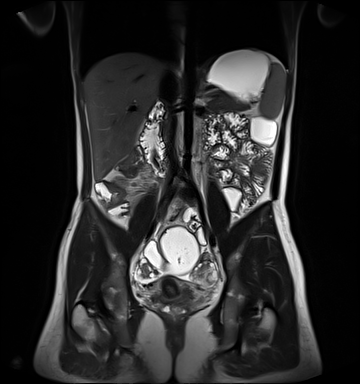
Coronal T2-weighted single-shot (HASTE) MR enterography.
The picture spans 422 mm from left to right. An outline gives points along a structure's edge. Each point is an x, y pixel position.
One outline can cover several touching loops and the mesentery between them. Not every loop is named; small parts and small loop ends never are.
The slice passes through the stomach on the left side, the duodenum, the small intestine on both sides, the cecum on the right side, the ascending colon on the right side, the descending colon on the left side, the sigmoid colon and the rectum.
The stomach lies at outline (239, 48) (261, 50) (271, 60) (270, 74) (261, 96) (255, 102) (243, 103) (237, 101) (217, 87) (205, 81) (206, 70) (217, 56) (226, 51).
The duodenum is seen at outline (157, 100) (160, 100) (165, 108) (164, 116) (160, 123) (167, 161) (166, 173) (163, 178) (157, 177) (152, 167) (145, 161) (138, 140) (147, 114).
Small intestine, 3 separate parts: outline (151, 239) (156, 241) (158, 251) (163, 260) (161, 267) (162, 270) (154, 268) (144, 259) (143, 248); outline (188, 207) (193, 208) (197, 212) (207, 241) (208, 257) (212, 260) (212, 261) (201, 262) (194, 268) (207, 255) (201, 252) (201, 245) (197, 236) (182, 220) (182, 213); outline (226, 112) (246, 116) (249, 119) (249, 139) (258, 146) (267, 148) (271, 153) (271, 163) (262, 194) (238, 217) (234, 217) (232, 214) (241, 213) (241, 203) (244, 198) (243, 191) (236, 186) (221, 184) (218, 181) (209, 162) (208, 154) (204, 150) (207, 126) (216, 114).
Cecum: outline (125, 198) (124, 199) (129, 203) (129, 209) (120, 219) (114, 218) (103, 206) (108, 203) (116, 202).
Ascending colon: outline (136, 145) (140, 146) (143, 157) (141, 167) (136, 169) (137, 176) (128, 182) (124, 198) (102, 205) (93, 192) (94, 183) (105, 180) (108, 173) (120, 161) (127, 157) (129, 152).
The descending colon appears in 2 parts: outline (228, 186) (233, 186) (240, 189) (243, 194) (236, 212) (229, 208) (223, 194) (220, 191) (222, 188); outline (258, 116) (273, 120) (277, 124) (276, 138) (271, 146) (259, 145) (250, 138) (250, 121) (253, 117).
Sigmoid colon: outline (172, 225) (182, 225) (196, 236) (200, 245) (200, 256) (194, 266) (182, 263) (168, 264) (165, 267) (167, 273) (162, 268) (164, 260) (158, 238) (166, 227).
The rectum lies in 2 separate regions: outline (166, 304) (185, 308) (187, 311) (178, 319) (174, 319) (170, 315) (160, 311) (159, 308); outline (181, 264) (193, 267) (187, 273) (183, 274) (172, 274) (166, 271) (166, 267) (168, 265).